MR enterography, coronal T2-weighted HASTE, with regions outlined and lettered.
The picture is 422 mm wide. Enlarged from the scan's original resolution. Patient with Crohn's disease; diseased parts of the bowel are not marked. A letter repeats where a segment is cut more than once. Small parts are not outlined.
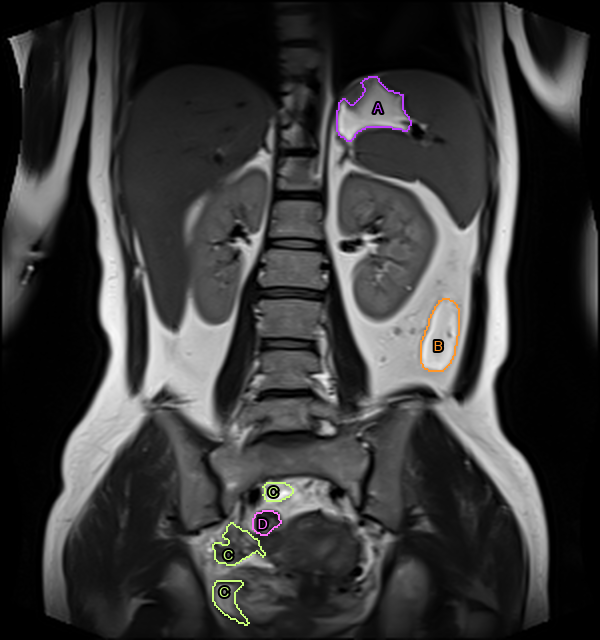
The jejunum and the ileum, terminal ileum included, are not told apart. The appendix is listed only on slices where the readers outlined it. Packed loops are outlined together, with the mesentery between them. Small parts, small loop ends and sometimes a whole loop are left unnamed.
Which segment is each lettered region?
A: stomach
B: descending colon
C: small intestine
D: sigmoid colon